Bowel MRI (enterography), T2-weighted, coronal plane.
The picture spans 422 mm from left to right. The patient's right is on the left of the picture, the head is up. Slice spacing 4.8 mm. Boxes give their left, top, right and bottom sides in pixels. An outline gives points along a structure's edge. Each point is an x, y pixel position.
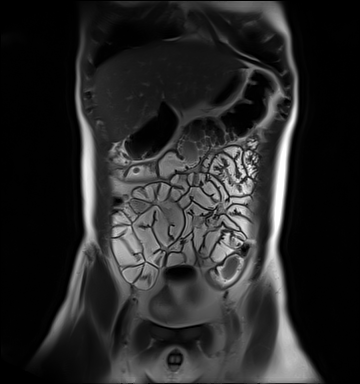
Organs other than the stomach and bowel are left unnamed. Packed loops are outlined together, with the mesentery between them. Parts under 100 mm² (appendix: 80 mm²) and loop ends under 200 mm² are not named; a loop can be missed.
This slice shows the stomach on the patient's left, the small intestine on both sides of the midline, the ascending colon on the patient's right, the transverse colon on both sides of the midline, the descending colon on the patient's left and the sigmoid colon.
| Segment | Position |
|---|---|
| stomach | outline (236, 70) (242, 72) (244, 75) (244, 81) (239, 90) (224, 105) (212, 105) (210, 103) (211, 98) (223, 86) (230, 75) |
| small intestine | outline (254, 133) (258, 135) (261, 146) (258, 178) (253, 192) (253, 201) (250, 205) (253, 224) (252, 237) (248, 238) (236, 250) (213, 266) (202, 268) (193, 264) (176, 264) (161, 268) (154, 284) (149, 289) (138, 289) (125, 281) (120, 274) (110, 248) (110, 216) (112, 212) (120, 208) (123, 203) (127, 201) (134, 187) (143, 186) (155, 181) (165, 181) (178, 173) (197, 171) (201, 160) (209, 151) (216, 152) (224, 146) (231, 144) (242, 145) (245, 140), excluding the area inside outline (220, 206) (223, 209) (224, 211) (223, 211) (222, 212) (220, 212) (219, 211) (219, 207) |
| ascending colon | box left=112, top=196, right=123, bottom=206 |
| transverse colon | outline (255, 69) (267, 73) (273, 79) (275, 90) (269, 96) (266, 116) (244, 136) (212, 147) (194, 167) (183, 172) (175, 173) (167, 179) (127, 183) (119, 180) (112, 174) (110, 158) (114, 153) (116, 146) (154, 116) (160, 102) (166, 102) (174, 111) (178, 119) (177, 127) (169, 142) (158, 153) (152, 157) (133, 160) (132, 164) (151, 160) (155, 161) (167, 150) (172, 149) (183, 127) (194, 118) (204, 116) (217, 118) (221, 113) (242, 97) (250, 74) |
| descending colon | outline (244, 243) (251, 244) (250, 256) (239, 279) (231, 285) (220, 277) (217, 264) (221, 263) |
| sigmoid colon | box left=163, top=265, right=196, bottom=281; outline (216, 265) (219, 277) (231, 286) (223, 290) (213, 288) (208, 283) (205, 276) (206, 272) |